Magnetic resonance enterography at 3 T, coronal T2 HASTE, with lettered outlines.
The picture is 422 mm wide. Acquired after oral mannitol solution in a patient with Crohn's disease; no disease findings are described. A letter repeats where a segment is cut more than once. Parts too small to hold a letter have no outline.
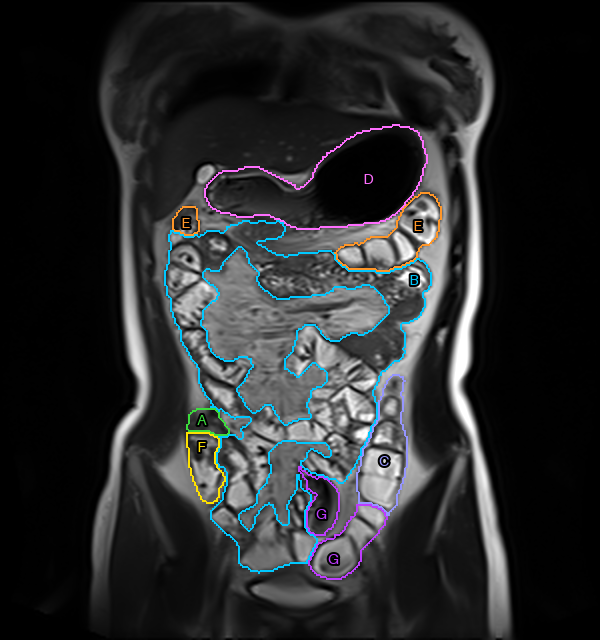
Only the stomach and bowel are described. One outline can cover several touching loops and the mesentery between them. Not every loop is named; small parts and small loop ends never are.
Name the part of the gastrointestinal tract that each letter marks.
A: ascending colon
B: small intestine
C: descending colon
D: stomach
E: transverse colon
F: cecum
G: sigmoid colon